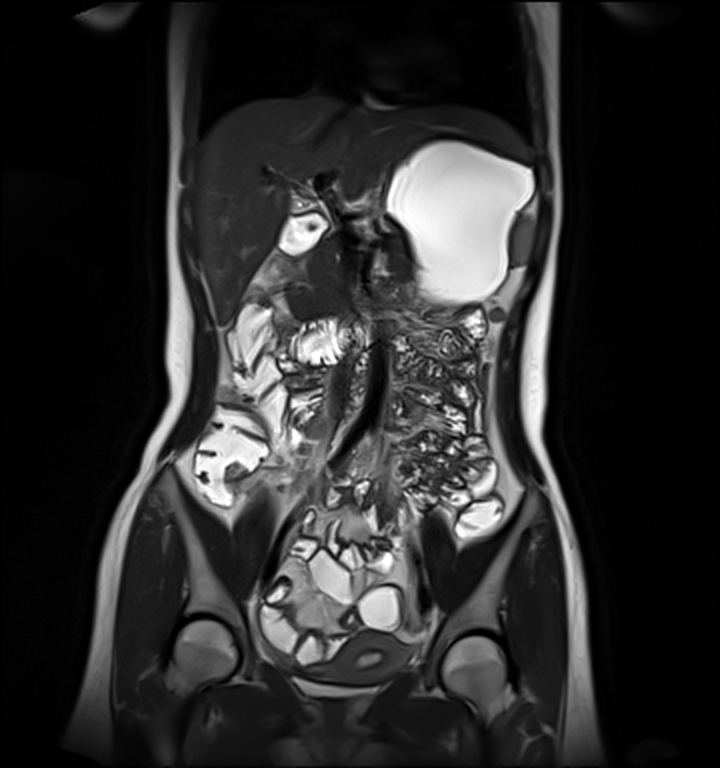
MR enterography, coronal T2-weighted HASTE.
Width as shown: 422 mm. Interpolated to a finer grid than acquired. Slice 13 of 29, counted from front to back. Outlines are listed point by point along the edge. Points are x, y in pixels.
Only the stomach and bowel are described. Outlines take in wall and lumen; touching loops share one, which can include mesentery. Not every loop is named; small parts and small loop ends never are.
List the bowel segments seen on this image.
The slice passes through the stomach on both sides, the duodenum on both sides, the small intestine (jejunum and ileum) on both sides, the cecum on the right side, the ascending colon on the right side, the transverse colon on the right side and the sigmoid colon.
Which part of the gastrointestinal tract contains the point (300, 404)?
Small intestine (jejunum and ileum).
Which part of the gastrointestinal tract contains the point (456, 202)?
Stomach.
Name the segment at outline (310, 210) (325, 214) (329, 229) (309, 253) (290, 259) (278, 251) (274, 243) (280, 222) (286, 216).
Duodenum.
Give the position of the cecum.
Outline (198, 452) (233, 458) (223, 474) (223, 481) (237, 494) (233, 507) (218, 507) (196, 493) (192, 485) (192, 456).
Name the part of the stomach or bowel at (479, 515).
Sigmoid colon.